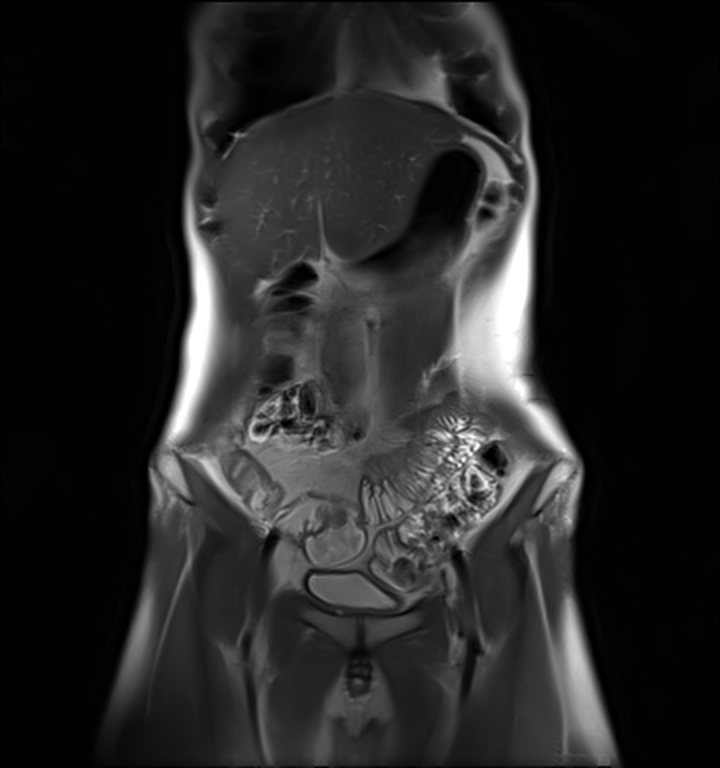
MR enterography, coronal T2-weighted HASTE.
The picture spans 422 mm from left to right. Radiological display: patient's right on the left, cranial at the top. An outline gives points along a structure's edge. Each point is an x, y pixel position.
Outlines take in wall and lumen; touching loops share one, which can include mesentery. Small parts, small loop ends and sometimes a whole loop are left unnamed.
The stomach is seen at outline 456,146 471,148 483,162 481,185 459,225 431,247 414,251 393,269 368,263 370,256 408,233 418,192 434,158.
The small intestine lies in 2 separate regions: outline 242,424 245,424 243,431 249,442 245,449 281,488 279,503 265,513 254,513 242,503 220,467 220,458 232,445 232,432; outline 462,400 471,402 483,416 487,443 463,466 445,495 435,500 429,515 410,515 383,529 370,527 365,549 335,571 312,567 300,542 274,525 278,508 308,494 329,500 336,508 355,506 362,474 393,474 404,467 406,446 412,439 408,425 412,416 432,406.
Transverse colon, 3 separate parts: outline 272,358 289,358 291,362 291,377 283,382 284,386 303,386 306,382 321,386 324,412 343,416 354,402 365,406 367,427 355,447 341,453 320,453 305,443 276,445 275,439 261,443 248,439 246,422 256,409 256,402 264,401 260,378; outline 302,262 315,270 315,281 301,292 307,305 301,309 284,309 282,304 286,296 278,295 274,290 286,270; outline 492,180 497,180 503,188 501,207 490,207 495,215 487,223 476,223 476,212 488,207 484,203 484,192.
The descending colon is seen at outline 488,442 505,442 513,454 511,471 499,478 501,501 493,509 474,517 467,527 444,533 445,543 433,551 424,551 394,527 394,522 410,516 429,516 436,500 446,495 448,486.
The sigmoid colon lies at outline 392,524 429,556 429,583 417,593 398,593 391,585 374,579 364,567 372,534.